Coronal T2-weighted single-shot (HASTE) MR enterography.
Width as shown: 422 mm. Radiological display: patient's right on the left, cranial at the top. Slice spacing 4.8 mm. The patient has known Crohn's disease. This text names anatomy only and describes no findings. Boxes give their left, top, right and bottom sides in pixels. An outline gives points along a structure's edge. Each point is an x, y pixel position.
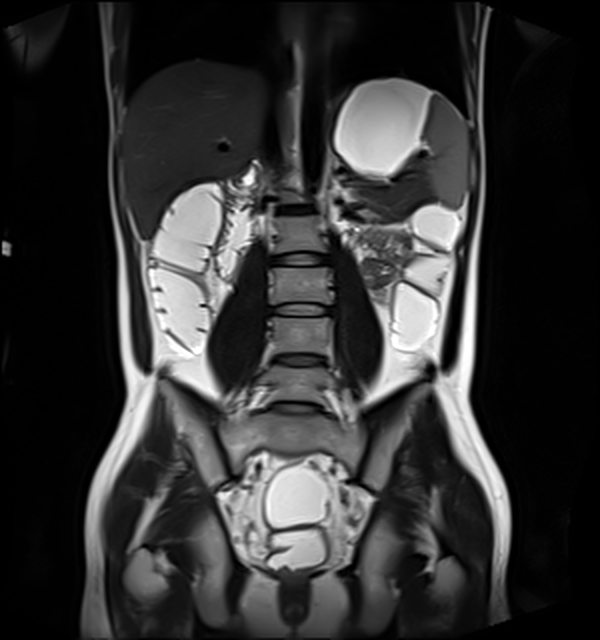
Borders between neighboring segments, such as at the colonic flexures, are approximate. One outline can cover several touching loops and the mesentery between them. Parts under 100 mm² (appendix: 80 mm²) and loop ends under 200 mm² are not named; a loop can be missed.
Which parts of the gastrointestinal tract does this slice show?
This slice shows the stomach on the patient's left, the duodenum on the patient's right, the small intestine (jejunum and ileum) on the patient's left, the ascending colon on the patient's right, the descending colon on the patient's left, the sigmoid colon and the rectum.
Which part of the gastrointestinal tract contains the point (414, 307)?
Descending colon.
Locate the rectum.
Box left=260, top=500, right=331, bottom=573.
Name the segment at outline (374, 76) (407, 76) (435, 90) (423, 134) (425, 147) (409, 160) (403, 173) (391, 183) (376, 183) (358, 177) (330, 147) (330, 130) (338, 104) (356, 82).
Stomach.
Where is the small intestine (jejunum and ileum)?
Outline (368, 224) (405, 230) (411, 236) (411, 253) (401, 264) (399, 277) (393, 282) (385, 305) (372, 299) (360, 271) (362, 254) (352, 249) (344, 239) (346, 230).